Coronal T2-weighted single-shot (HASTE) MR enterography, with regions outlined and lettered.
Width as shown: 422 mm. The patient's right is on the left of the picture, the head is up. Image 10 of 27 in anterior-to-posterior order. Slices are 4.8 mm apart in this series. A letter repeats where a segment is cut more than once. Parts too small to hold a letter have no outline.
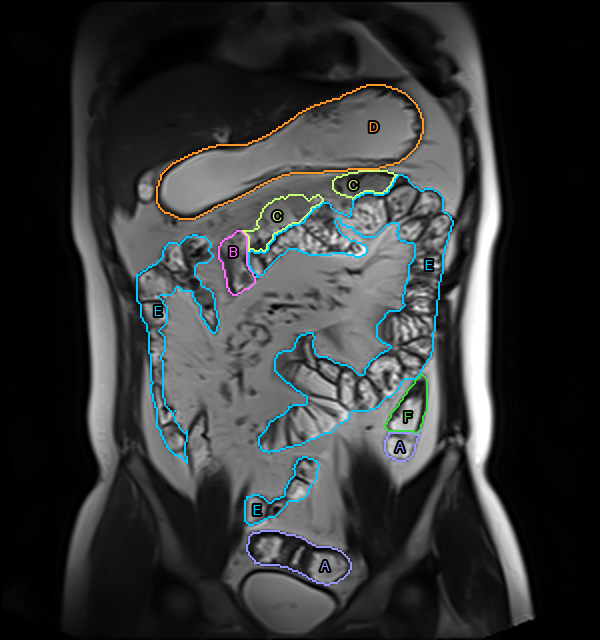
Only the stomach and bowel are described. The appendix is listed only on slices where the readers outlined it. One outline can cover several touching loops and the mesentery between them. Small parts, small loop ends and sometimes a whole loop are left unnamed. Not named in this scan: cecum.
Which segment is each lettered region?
A: sigmoid colon
B: ascending colon
C: transverse colon
D: stomach
E: jejunum/ileum
F: descending colon